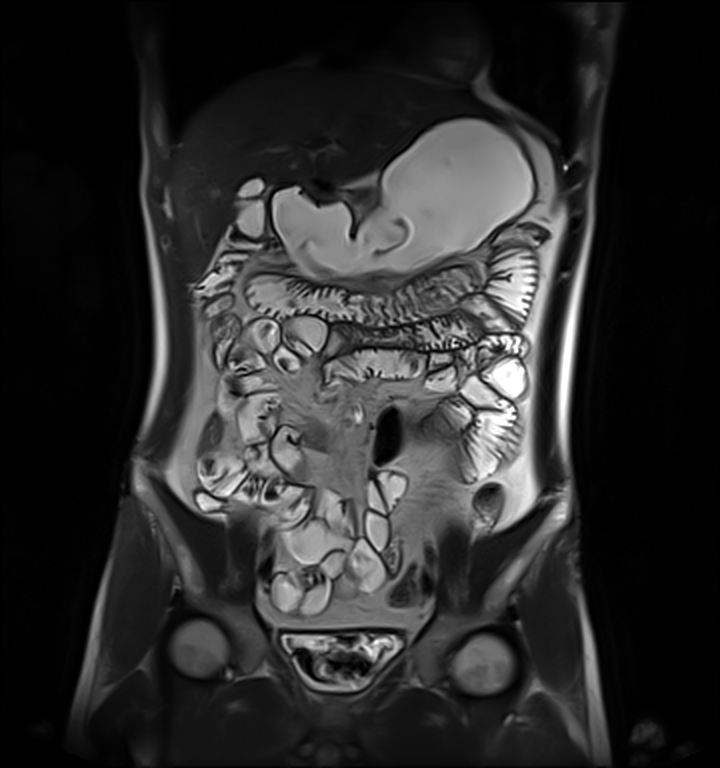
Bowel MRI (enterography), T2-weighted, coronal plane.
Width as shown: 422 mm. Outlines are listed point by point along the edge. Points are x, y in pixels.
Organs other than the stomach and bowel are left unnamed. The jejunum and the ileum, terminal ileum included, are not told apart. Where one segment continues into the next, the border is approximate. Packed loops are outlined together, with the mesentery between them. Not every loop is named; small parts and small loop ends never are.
This slice shows the stomach on both sides of the midline, the small intestine (jejunum and ileum) on both sides of the midline, the ascending colon to the right of the midline, the transverse colon to the left of the midline, the descending colon to the left of the midline and the sigmoid colon.
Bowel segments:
- Stomach: outline 458,114 499,118 525,142 537,174 537,197 521,217 479,249 411,275 370,273 318,281 296,271 268,223 266,200 274,188 299,182 318,200 345,200 359,220 376,201 376,182 382,166 420,130
- Small intestine (jejunum and ileum): outline 506,244 537,246 539,261 529,271 539,270 539,281 523,326 529,353 525,356 527,391 517,400 519,451 513,461 504,463 489,477 462,483 448,465 446,448 416,435 418,422 436,405 436,398 422,387 421,379 370,379 324,389 319,357 308,359 291,375 271,372 281,392 279,421 299,428 302,422 311,420 323,430 321,447 303,448 298,482 316,490 337,492 361,516 370,470 395,470 407,476 407,491 389,514 391,543 383,552 383,563 393,577 373,593 346,591 336,585 327,609 317,615 278,611 266,591 268,580 276,570 293,570 298,564 280,543 270,514 259,507 230,503 227,517 220,519 202,513 192,497 198,485 194,440 210,412 216,411 216,390 224,381 226,352 238,335 240,320 247,322 264,315 248,303 244,295 246,280 254,274 289,276 282,282 301,276 312,284 339,286 364,296 387,296 408,280 450,264 471,262 485,274 488,256, minus the area inside outline 220,412 233,418 239,439 243,444 241,453 232,453 225,449 220,449 219,451 212,449 222,439 226,431 226,418
- Ascending colon: outline 256,200 267,206 267,231 257,253 243,264 229,286 235,296 229,311 239,318 239,329 225,352 223,381 218,389 220,372 210,357 210,322 214,318 202,315 202,304 196,301 194,294 200,282 218,265 222,252 236,249 226,237 226,228
- Transverse colon: outline 514,222 535,222 549,230 549,239 539,247 521,241 502,241 495,249 490,249 492,238
- Descending colon: outline 488,482 503,486 505,507 497,525 486,531 476,529 474,525 472,498 476,490
- Sigmoid colon: outline 390,406 401,412 405,422 403,449 387,465 374,465 372,446 376,422 382,410; outline 392,542 399,544 401,550 401,569 397,575 384,563 384,552; outline 406,572 411,574 417,586 419,601 409,607 392,607 386,599 388,590